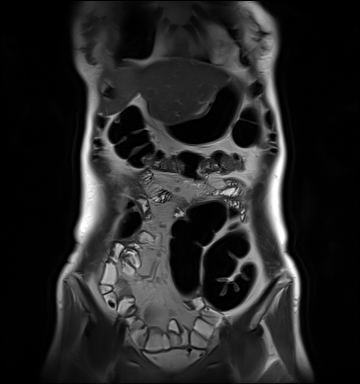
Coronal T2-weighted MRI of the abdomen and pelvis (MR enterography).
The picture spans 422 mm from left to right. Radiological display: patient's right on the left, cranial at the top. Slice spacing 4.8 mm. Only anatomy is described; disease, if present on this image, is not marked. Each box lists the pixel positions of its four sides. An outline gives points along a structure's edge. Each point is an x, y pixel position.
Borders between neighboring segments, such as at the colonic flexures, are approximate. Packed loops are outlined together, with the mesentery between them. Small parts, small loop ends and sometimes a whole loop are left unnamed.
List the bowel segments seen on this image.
Seen on this image: the stomach, the small bowel on both sides of the midline, the transverse colon on both sides of the midline and the sigmoid colon.
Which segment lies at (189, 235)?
Sigmoid colon.
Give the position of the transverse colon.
Outline (130, 105) (136, 105) (141, 110) (146, 122) (145, 128) (149, 133) (149, 138) (153, 143) (155, 150) (161, 151) (166, 160) (184, 149) (190, 149) (206, 157) (216, 150) (222, 150) (227, 155) (232, 153) (240, 155) (243, 162) (242, 169) (235, 169) (227, 174) (223, 174) (216, 169) (206, 174) (202, 173) (201, 178) (188, 178) (176, 171) (156, 171) (152, 166) (151, 160) (140, 167) (131, 165) (126, 159) (116, 154) (114, 145) (109, 141) (107, 136) (108, 128) (113, 119); box left=231, top=105, right=262, bottom=147.
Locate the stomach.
Outline (229, 83) (234, 84) (241, 92) (242, 102) (235, 117) (228, 126) (226, 134) (221, 139) (212, 143) (194, 146) (184, 144) (168, 133) (166, 126) (193, 118) (204, 112) (213, 100) (216, 92).
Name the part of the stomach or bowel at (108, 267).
Small bowel.